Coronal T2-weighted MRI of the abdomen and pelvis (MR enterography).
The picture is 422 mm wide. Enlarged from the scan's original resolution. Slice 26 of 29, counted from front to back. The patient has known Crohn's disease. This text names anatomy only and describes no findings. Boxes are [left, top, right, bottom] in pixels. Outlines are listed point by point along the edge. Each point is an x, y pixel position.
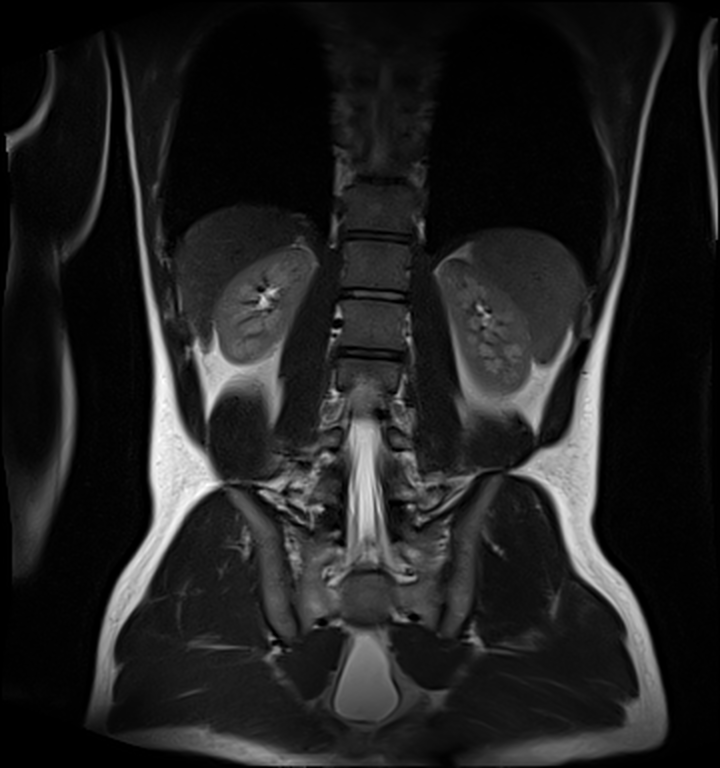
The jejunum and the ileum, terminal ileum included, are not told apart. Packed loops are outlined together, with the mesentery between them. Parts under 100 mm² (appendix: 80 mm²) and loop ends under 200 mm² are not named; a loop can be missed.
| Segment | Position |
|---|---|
| rectum | box [330, 628, 403, 723] |